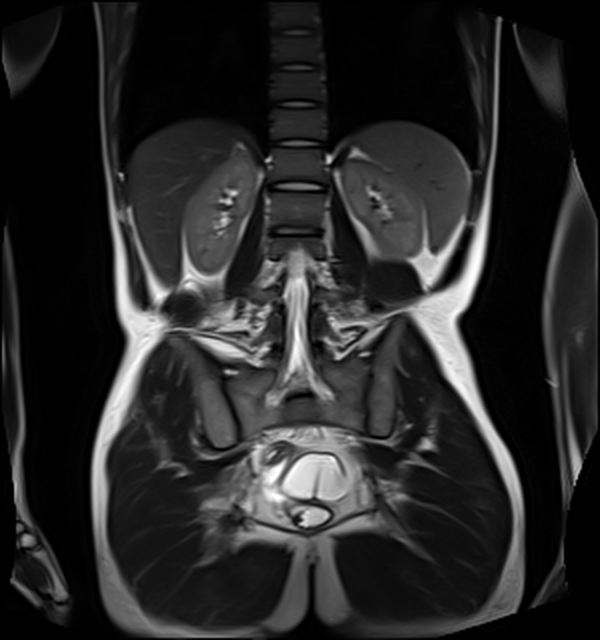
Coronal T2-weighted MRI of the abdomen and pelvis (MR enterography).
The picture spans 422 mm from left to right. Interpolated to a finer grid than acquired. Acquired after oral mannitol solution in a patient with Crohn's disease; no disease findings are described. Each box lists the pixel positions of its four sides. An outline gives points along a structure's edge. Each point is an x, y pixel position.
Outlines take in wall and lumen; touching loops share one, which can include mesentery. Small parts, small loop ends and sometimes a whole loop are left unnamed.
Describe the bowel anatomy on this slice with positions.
Sigmoid colon: box left=258, top=442, right=353, bottom=501.
The rectum occupies box left=286, top=498, right=333, bottom=529.